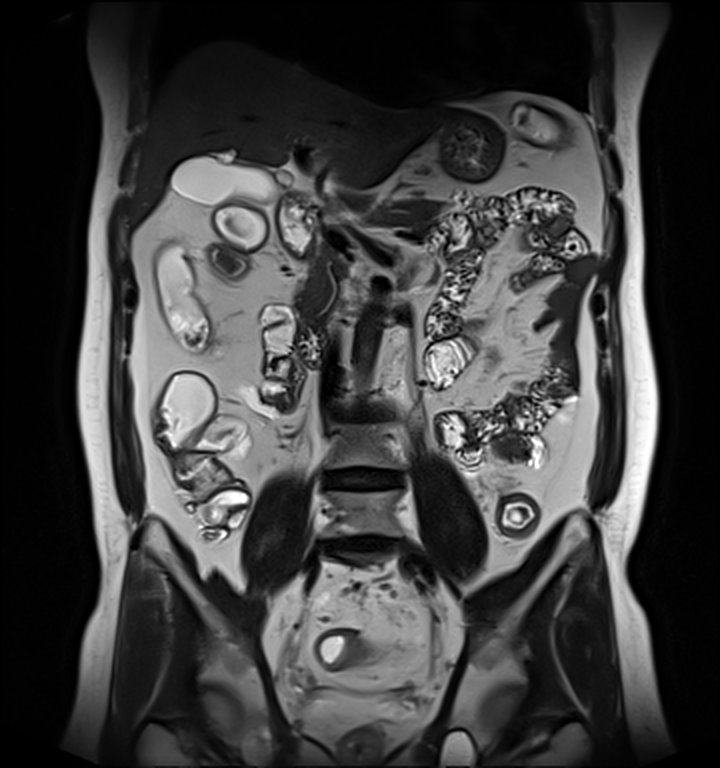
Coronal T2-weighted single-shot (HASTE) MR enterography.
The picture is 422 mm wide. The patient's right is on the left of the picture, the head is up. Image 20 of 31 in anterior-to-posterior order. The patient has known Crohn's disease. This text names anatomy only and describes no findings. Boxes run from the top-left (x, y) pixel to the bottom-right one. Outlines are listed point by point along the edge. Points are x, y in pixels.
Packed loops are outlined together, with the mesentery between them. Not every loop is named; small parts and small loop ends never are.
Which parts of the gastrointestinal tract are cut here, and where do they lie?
This slice shows the stomach on the left side, the duodenum on the right side, the small bowel on both sides, the cecum on the right side, the ascending colon on the right side, the transverse colon on both sides, the descending colon on the left side, the sigmoid colon and the rectum.
The stomach lies at box (438, 112) to (505, 185).
Duodenum, 2 separate parts: box (274, 190) to (319, 261); box (294, 322) to (327, 371).
The small bowel lies in 4 separate regions: outline 220,412 239,414 249,422 249,447 243,457 216,457 198,449 206,428; box (198, 484) to (251, 541); outline 270,302 293,306 295,333 291,351 293,359 305,370 297,407 273,419 252,411 240,397 244,386 259,384 262,379 262,326 258,316 260,308; outline 522,186 541,186 567,194 575,202 575,225 591,246 593,271 575,318 579,395 543,430 549,459 541,469 510,465 488,453 485,465 475,477 470,477 438,445 434,416 442,410 461,410 466,414 489,410 516,384 535,380 542,373 548,344 558,324 539,333 532,324 546,309 546,298 560,278 552,275 514,293 508,287 508,278 526,265 528,254 520,245 520,230 506,229 485,252 481,273 461,310 466,320 481,322 475,334 479,353 451,387 434,391 422,379 422,354 426,347 422,320 444,277 442,254 448,232 438,231 436,224 454,209 452,192 491,196.
The cecum is seen at outline 162,450 209,454 229,470 231,479 194,509 198,504 190,501 191,493 174,483.
The ascending colon appears in 2 parts: box (154, 370) to (217, 453); box (206, 200) to (271, 281).
Transverse colon, 2 separate parts: box (154, 244) to (213, 355); outline 516,102 531,102 551,112 543,116 543,125 529,143 520,141 510,125 510,110.
Descending colon: outline 552,112 565,118 573,128 571,143 559,151 532,147 530,142 544,125 544,116.
The sigmoid colon appears in 2 parts: box (314, 628) to (373, 671); box (496, 492) to (541, 537).
The rectum lies at box (336, 724) to (385, 767).